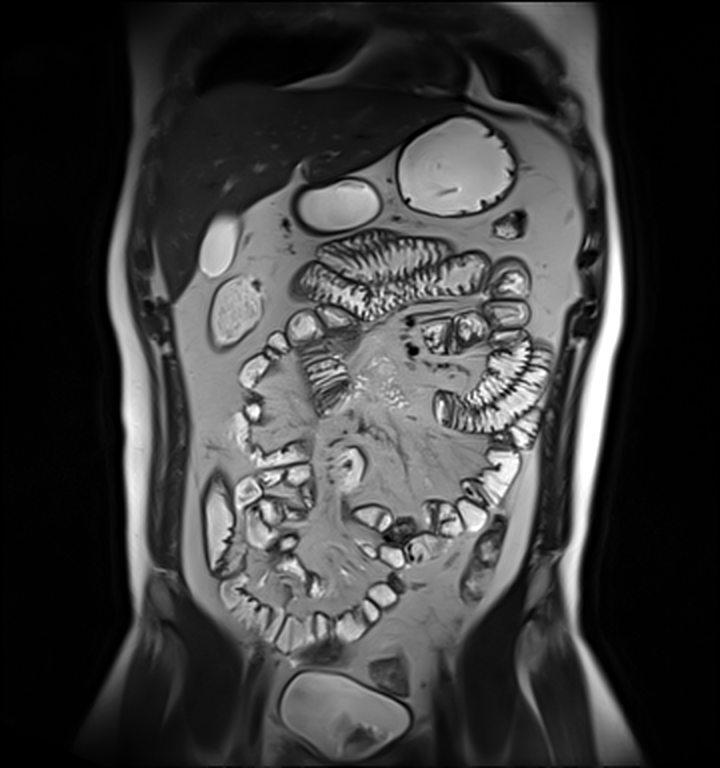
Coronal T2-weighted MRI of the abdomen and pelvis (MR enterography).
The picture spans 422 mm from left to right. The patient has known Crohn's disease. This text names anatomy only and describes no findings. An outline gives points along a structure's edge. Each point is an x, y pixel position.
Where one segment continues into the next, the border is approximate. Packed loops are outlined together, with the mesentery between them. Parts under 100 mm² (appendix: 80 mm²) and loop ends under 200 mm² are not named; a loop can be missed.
{"stomach": "outline 342,176 371,182 383,200 383,211 369,225 355,231 337,235 306,233 290,211 292,194 302,184 321,184; outline 456,112 477,112 505,132 519,162 517,183 505,201 481,213 467,217 420,213 398,195 394,179 398,152 416,130", "jejunum/ileum": "outline 372,228 393,230 400,236 449,238 458,252 483,250 494,266 504,256 517,256 527,262 531,289 525,303 529,304 531,315 525,329 532,338 549,344 553,354 547,381 533,406 539,410 541,421 531,451 519,456 519,471 505,497 497,509 485,510 485,527 462,531 453,538 449,551 414,561 402,569 399,577 405,588 403,595 397,605 379,610 379,621 370,623 359,641 346,643 330,635 309,647 282,651 275,643 246,629 237,615 226,613 218,593 220,580 206,571 198,500 206,476 216,468 225,470 234,490 242,476 262,469 238,455 230,418 246,405 238,379 244,360 264,347 270,332 283,332 294,312 302,308 315,310 320,305 317,299 292,297 290,280 294,272 318,257 314,246 320,242, not counting the area inside outline 472,294 481,294 483,298 477,309 430,319 415,339 426,352 442,356 457,354 464,346 480,340 491,348 483,356 487,369 481,372 473,391 438,389 429,398 436,422 466,434 489,434 489,449 483,454 489,463 475,477 459,480 457,487 465,495 456,497 453,503 437,497 422,501 419,509 433,531 418,531 413,517 394,517 390,508 381,503 350,509 354,490 368,475 368,460 359,441 348,443 337,452 335,466 341,474 339,515 344,522 355,520 381,534 383,543 375,547 362,543 359,551 370,562 379,560 391,571 385,581 370,583 365,597 339,617 321,609 303,617 286,617 283,607 278,609 260,601 255,593 244,589 252,581 244,571 248,565 246,542 256,550 265,548 270,554 283,552 272,557 269,565 291,578 296,586 305,588 306,598 323,598 326,582 292,553 300,541 298,534 272,527 282,522 301,524 310,515 308,508 316,501 316,488 312,483 314,470 306,462 312,459 314,442 290,439 279,447 264,447 257,441 248,441 248,426 264,417 264,398 254,386 278,365 280,354 321,336 319,345 305,348 299,373 315,409 324,416 335,414 361,400 370,387 367,369 360,369 353,376 352,385 342,363 352,357 362,339 362,320 375,320 404,304 431,304, outline 278,486 301,486 301,505 282,505 277,497 264,495 266,488 273,490 and outline 238,518 243,520 243,523 245,524 245,539 244,534 241,531 236,533 236,522 238,521; outline 372,356 381,356 389,360 391,373 397,376 395,383 401,386 407,396 405,415 392,411 380,401 376,388 384,385 384,378 381,369 368,365", "ascending colon": "outline 218,318 245,320 253,331 233,349 216,353 208,343 206,326", "transverse colon": "outline 236,274 251,274 263,280 259,321 255,325 250,325 245,319 229,317 208,321 214,290; outline 508,208 527,210 527,233 515,239 496,239 490,229 492,220", "descending colon": "outline 496,510 507,512 509,527 499,559 495,563 486,563 479,555 474,557 472,544 490,525", "sigmoid colon": "outline 328,638 337,638 343,646 343,653 337,661 333,665 306,665 302,654; outline 398,654 407,656 409,695 396,699 384,693 370,679 368,664 376,658; outline 478,556 486,564 497,562 497,565 485,584 481,601 472,605 464,603 460,597 460,576 468,567 470,558"}